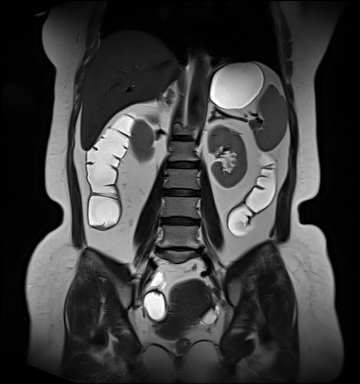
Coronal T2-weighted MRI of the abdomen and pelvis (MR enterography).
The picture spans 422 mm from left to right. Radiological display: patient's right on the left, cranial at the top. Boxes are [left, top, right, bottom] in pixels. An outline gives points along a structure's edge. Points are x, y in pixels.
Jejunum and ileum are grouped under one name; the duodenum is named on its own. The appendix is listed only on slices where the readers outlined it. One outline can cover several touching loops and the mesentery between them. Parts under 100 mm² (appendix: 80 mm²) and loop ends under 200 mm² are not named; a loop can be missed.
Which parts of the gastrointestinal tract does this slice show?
Seen on this image: the stomach on the patient's left, the ascending colon on the patient's right, the descending colon on the patient's left, the sigmoid colon on the patient's right and the rectum.
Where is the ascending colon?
Box [85, 113, 135, 230].
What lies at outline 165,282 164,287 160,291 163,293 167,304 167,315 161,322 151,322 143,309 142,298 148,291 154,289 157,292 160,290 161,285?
Sigmoid colon.
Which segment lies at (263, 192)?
Descending colon.
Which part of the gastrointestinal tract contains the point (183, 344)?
Rectum.
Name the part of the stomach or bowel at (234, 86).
Stomach.